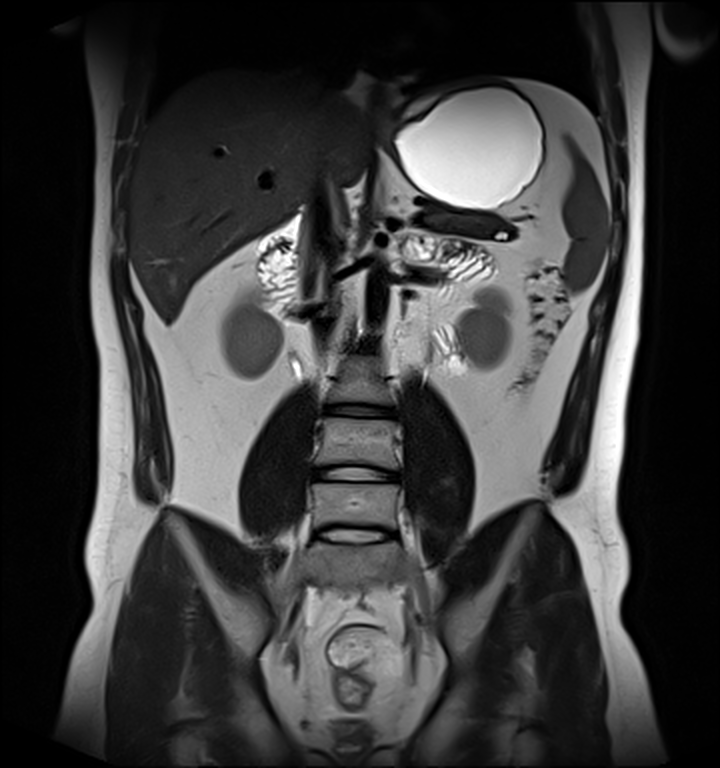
Bowel MRI (enterography), T2-weighted, coronal plane.
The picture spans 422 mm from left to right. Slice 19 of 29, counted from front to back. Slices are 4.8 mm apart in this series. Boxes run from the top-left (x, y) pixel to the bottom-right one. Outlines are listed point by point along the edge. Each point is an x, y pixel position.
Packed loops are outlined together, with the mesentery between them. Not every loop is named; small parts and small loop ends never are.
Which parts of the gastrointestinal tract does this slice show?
This slice shows the stomach on the left side, the duodenum on both sides, the small intestine (jejunum and ileum) on the left side, the descending colon on the left side, the sigmoid colon and the rectum.
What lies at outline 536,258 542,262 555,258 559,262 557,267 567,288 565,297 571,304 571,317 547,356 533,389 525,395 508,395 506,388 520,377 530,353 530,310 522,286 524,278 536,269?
Descending colon.
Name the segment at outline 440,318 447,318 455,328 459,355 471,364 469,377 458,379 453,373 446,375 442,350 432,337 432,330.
Small intestine (jejunum and ileum).
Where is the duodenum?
Outline 296,210 305,212 305,219 299,224 297,248 301,301 283,315 292,324 303,322 307,329 286,329 268,313 252,267 258,242 281,226; box (398, 230) to (439, 261).
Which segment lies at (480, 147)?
Stomach.
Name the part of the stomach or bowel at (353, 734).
Rectum.